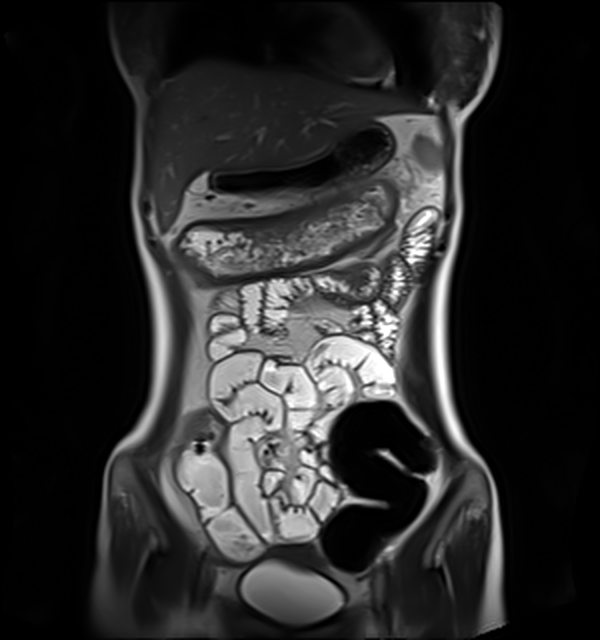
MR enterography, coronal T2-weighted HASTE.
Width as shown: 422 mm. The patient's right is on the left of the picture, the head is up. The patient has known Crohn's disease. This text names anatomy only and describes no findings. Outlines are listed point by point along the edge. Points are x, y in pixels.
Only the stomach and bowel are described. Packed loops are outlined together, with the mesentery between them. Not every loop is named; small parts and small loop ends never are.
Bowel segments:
- Stomach: outline 368,120 385,124 393,132 397,147 393,157 367,177 344,181 317,193 263,199 220,195 208,187 208,174 214,168 283,168 319,154 344,132
- Jejunum/ileum: outline 426,206 435,206 439,210 439,221 433,249 399,310 401,323 393,360 397,372 395,393 389,398 391,401 370,401 358,387 349,402 351,405 337,414 329,430 329,465 343,492 343,501 321,526 315,539 307,543 280,541 270,545 259,559 245,563 228,561 212,545 194,504 176,487 172,477 172,450 184,441 188,424 210,407 206,397 206,376 212,362 206,355 206,322 212,313 212,298 224,286 276,274 309,274 308,270 343,268 354,262 379,264 390,252 398,249 402,228 412,214, excluding the area inside outline 312,298 325,300 340,310 347,310 349,319 345,325 329,317 314,319 313,329 319,334 319,339 311,344 301,361 294,361 289,355 268,355 261,349 244,347 252,334 283,340 288,335 286,322 292,310 301,310 304,302, outline 224,430 225,430 225,441 223,442 223,447 225,448 225,457 224,454 222,453 222,450 220,449 220,444 222,443 222,436 224,435 and outline 284,430 287,430 289,432 291,443 293,444 293,447 297,450 297,453 295,454 297,456 297,465 295,466 293,473 289,477 288,477 288,466 286,465 286,462 284,460 286,459 286,456 290,453 290,446 286,443 286,440 282,435 282,432
- Transverse colon: outline 380,178 397,184 399,207 393,235 367,259 350,255 317,269 204,287 196,283 172,249 174,238 192,220 279,214 331,200 358,182
- Sigmoid colon: outline 380,400 401,406 405,415 425,432 439,467 431,475 415,476 427,482 429,497 409,527 392,539 367,569 361,573 344,573 326,559 318,534 342,506 376,502 352,495 336,477 330,461 330,430 338,414 348,406, excluding the area inside outline 382,450 387,450 387,451 389,452 389,453 391,454 391,455 393,456 393,457 395,458 398,462 401,462 401,463 403,464 403,467 405,468 405,471 404,471 401,467 398,467 398,466 396,465 396,462 394,461 394,460 392,459 389,455 386,455 385,453 382,453